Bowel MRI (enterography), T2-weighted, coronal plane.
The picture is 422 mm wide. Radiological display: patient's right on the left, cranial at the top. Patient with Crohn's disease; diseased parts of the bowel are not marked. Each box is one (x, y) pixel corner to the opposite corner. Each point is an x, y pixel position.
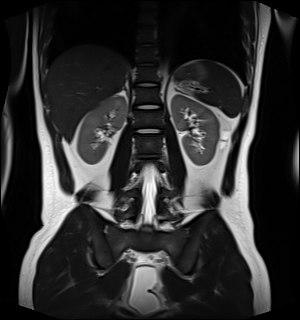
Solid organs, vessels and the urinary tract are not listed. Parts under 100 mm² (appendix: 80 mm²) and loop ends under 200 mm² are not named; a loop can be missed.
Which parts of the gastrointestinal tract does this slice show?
This slice shows the descending colon on the patient's left, the sigmoid colon and the rectum.
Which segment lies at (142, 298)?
Rectum.
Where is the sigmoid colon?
Box (137, 256) to (151, 264).
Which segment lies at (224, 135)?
Descending colon.